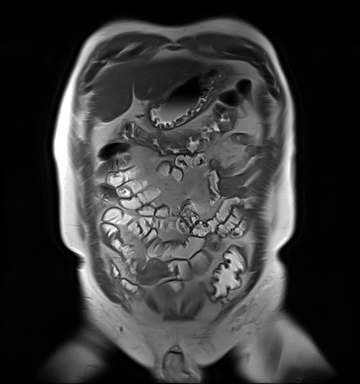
Coronal T2-weighted single-shot (HASTE) MR enterography: 5 slices, ordered from front to back.
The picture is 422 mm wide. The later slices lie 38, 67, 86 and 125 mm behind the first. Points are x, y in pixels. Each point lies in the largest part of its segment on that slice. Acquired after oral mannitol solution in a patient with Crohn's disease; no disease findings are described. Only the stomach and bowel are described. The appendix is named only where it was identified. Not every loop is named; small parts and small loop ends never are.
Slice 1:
Stomach (189, 99), jejunum/ileum (117, 212), transverse colon (230, 106), sigmoid colon (227, 276).
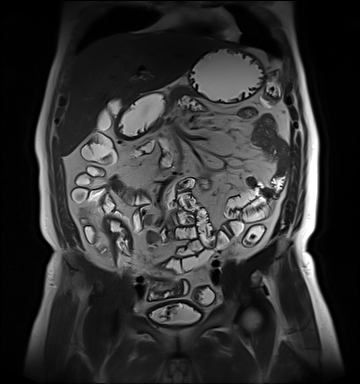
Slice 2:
Stomach (225, 75), jejunum/ileum (279, 182), cecum (89, 232), transverse colon (100, 150), sigmoid colon (181, 288).
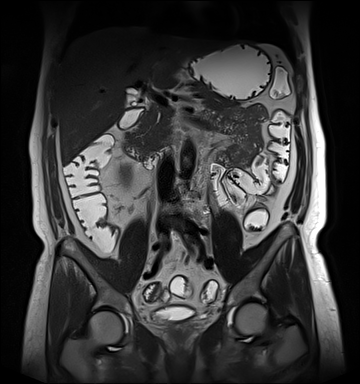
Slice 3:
Stomach (238, 72), duodenum (150, 161), jejunum/ileum (266, 181), cecum (105, 236), ascending colon (88, 200), transverse colon (100, 149), descending colon (279, 129), sigmoid colon (180, 286).
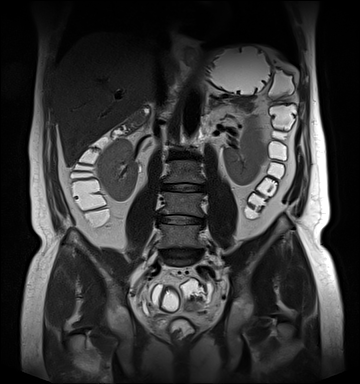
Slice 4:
Stomach (237, 70), duodenum (139, 118), ascending colon (86, 191), transverse colon (282, 85), descending colon (283, 112), sigmoid colon (166, 297), rectum (180, 329).
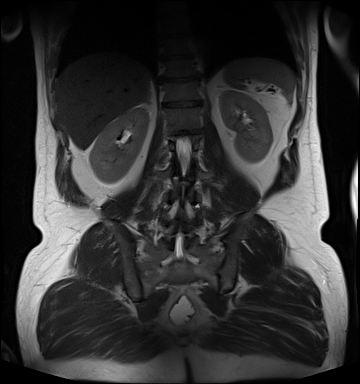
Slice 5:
Rectum (182, 311).
In order along the tract: stomach (slices 1, 2, 3 and 4); duodenum (slices 3 and 4); jejunum/ileum (slices 1, 2 and 3); cecum (slices 2 and 3); ascending colon (slices 3 and 4); transverse colon (slices 1, 2, 3 and 4); descending colon (slices 3 and 4); sigmoid colon (slices 1, 2, 3 and 4); rectum (slices 4 and 5).